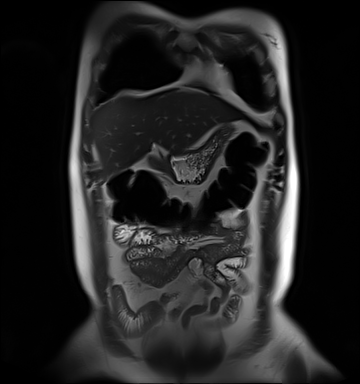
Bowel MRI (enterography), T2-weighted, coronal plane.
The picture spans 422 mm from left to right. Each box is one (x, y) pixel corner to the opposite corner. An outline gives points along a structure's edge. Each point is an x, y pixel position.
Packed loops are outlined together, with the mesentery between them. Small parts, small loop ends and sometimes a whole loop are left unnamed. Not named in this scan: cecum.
The slice passes through the stomach on both sides, the small intestine (jejunum and ileum) on both sides and the transverse colon on both sides.
{"stomach": "outline 224,125 230,125 235,130 225,142 206,178 201,183 178,184 166,171 154,168 149,164 148,158 150,156 164,162 170,153 197,148 216,129", "small intestine (jejunum and ileum)": "outline 112,284 119,284 122,287 127,303 134,311 149,301 158,300 163,293 176,293 177,295 164,306 164,315 160,319 152,324 140,336 130,338 123,334 115,318 110,298 110,286; outline 242,210 246,210 249,216 248,234 243,245 248,247 250,252 248,255 248,264 241,270 249,285 249,290 241,297 241,304 236,319 227,325 220,324 219,321 230,295 233,293 231,290 221,303 218,310 214,314 210,314 209,308 212,298 221,295 221,290 215,284 211,284 213,289 208,295 206,295 203,289 197,285 198,280 193,277 186,268 182,269 174,279 162,287 155,287 145,283 131,271 129,266 122,259 125,249 116,244 112,237 113,228 117,224 150,227 160,233 200,233 218,224 220,216 226,222; outline 205,301 207,304 207,309 201,313 191,316 186,324 182,322 181,314 176,320 169,318 169,312 175,307 180,305 182,306 182,314 189,307 202,304", "transverse colon": "outline 243,131 248,131 259,141 266,141 269,144 267,159 263,165 256,169 257,184 252,199 245,208 235,208 222,213 218,223 200,232 157,230 148,225 119,223 110,216 113,201 107,192 106,184 112,176 128,169 134,171 144,169 154,173 162,182 170,198 176,197 196,207 202,193 216,179 219,170 226,166 224,152 227,144"}